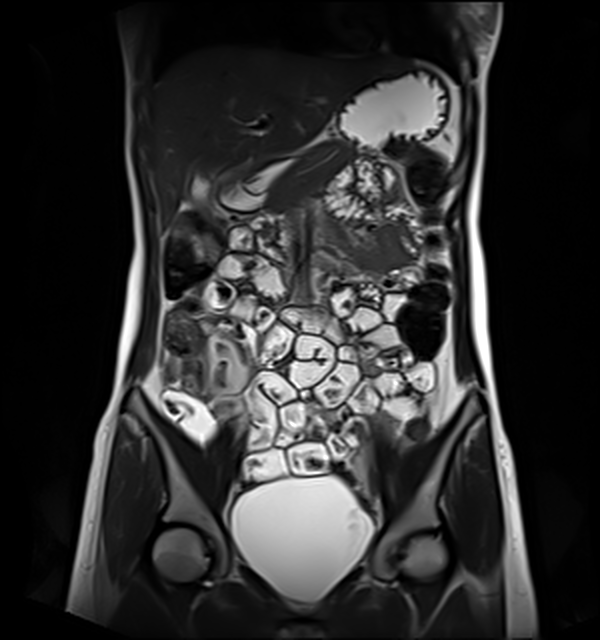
Coronal T2-weighted single-shot (HASTE) MR enterography.
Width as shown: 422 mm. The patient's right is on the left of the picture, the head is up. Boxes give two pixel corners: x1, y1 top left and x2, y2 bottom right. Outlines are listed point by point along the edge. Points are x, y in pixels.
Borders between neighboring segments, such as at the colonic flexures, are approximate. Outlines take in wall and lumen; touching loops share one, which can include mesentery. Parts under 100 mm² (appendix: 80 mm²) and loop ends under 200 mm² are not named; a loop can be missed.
The slice passes through the stomach on both sides, the small intestine on both sides, the cecum on the right side, the ascending colon on the right side, the transverse colon on the left side, the descending colon on the left side and the sigmoid colon on the left side.
Stomach, 2 separate parts: outline 272,156 287,156 295,161 275,178 267,201 259,211 240,215 220,207 216,188 222,178 249,172; box x1=334 y1=66 x2=449 y2=155.
Small intestine: outline 358,154 375,156 389,164 399,176 405,199 415,210 423,279 409,286 405,301 397,308 395,333 403,347 420,364 431,364 435,368 435,383 415,398 417,413 407,422 399,439 392,437 397,419 383,411 367,418 361,432 361,445 349,456 353,469 343,459 334,459 331,471 325,475 288,473 259,483 244,481 240,464 248,453 244,447 246,426 250,423 248,416 238,415 218,423 215,437 205,445 186,435 158,407 158,398 164,389 160,373 162,348 172,356 193,358 208,345 208,334 200,319 200,300 195,295 182,296 188,286 216,277 214,270 224,253 224,236 228,233 228,226 236,222 247,222 262,212 285,216 277,223 287,240 281,273 289,294 292,289 290,278 306,256 316,246 330,245 326,226 332,218 322,207 326,184, excluding the area inside outline 338,224 345,226 354,236 357,236 358,238 367,238 368,236 373,236 374,232 377,230 379,249 376,249 375,251 370,251 369,249 362,249 361,247 358,247 355,243 352,243 349,239 346,239 344,232 340,229 340,226.
The cecum occupies box x1=162 y1=312 x2=207 y2=355.
The ascending colon is seen at outline 190,206 207,206 216,218 227,222 223,253 209,275 199,283 188,285 177,299 168,299 162,283 162,248 168,239 166,232 180,212.
Transverse colon, 2 separate parts: outline 432,262 449,268 449,279 445,284 449,288 449,307 443,314 445,345 441,355 433,363 424,363 398,335 398,308 410,303 410,290 424,279 424,268; outline 438,170 445,170 449,174 447,195 439,202 439,223 445,234 445,247 437,255 432,255 424,247 426,224 420,217 420,206 414,201 414,194 406,189 406,184.
The descending colon is seen at outline 392,138 413,138 424,148 437,148 443,152 449,165 406,183 404,166 388,159 384,153 386,142.
Sigmoid colon: outline 426,408 427,415 431,420 429,435 423,439 408,437 406,433 408,422 420,414 425,414.